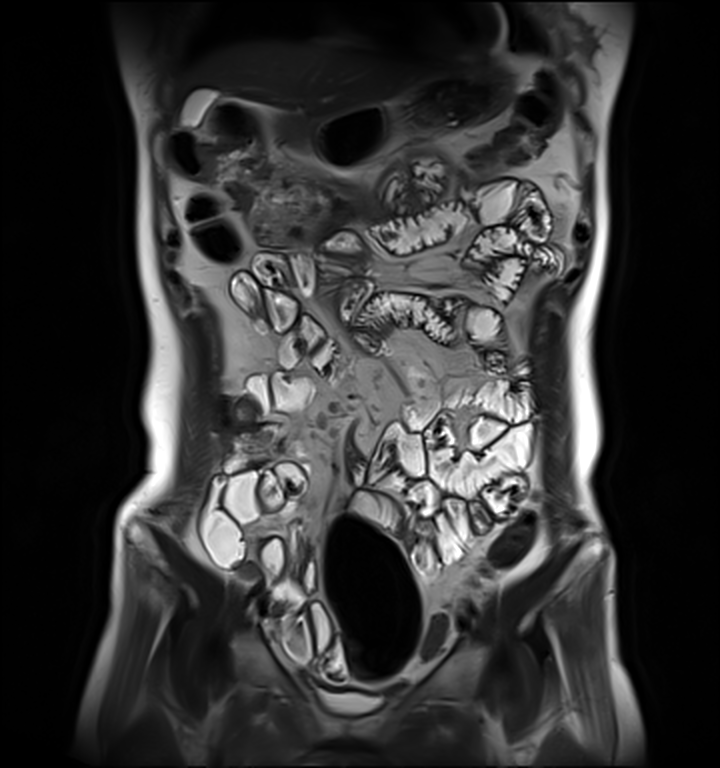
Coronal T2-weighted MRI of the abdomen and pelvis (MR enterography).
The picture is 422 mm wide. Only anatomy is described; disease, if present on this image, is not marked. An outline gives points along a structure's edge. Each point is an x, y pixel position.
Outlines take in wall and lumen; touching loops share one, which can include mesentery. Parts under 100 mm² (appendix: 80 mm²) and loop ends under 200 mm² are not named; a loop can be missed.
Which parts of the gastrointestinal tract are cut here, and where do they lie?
This slice shows the stomach on both sides, the small intestine on both sides, the ascending colon on the right side, the transverse colon on both sides and the sigmoid colon.
Stomach: outline (484, 68) (503, 68) (515, 80) (509, 105) (495, 119) (479, 127) (441, 135) (414, 135) (396, 129) (373, 159) (357, 169) (328, 165) (311, 149) (300, 149) (276, 133) (282, 118) (394, 100) (409, 102) (434, 80).
The small intestine lies in 2 separate regions: outline (410, 148) (433, 150) (454, 168) (478, 178) (511, 176) (531, 180) (541, 188) (553, 214) (551, 241) (565, 254) (563, 269) (528, 275) (505, 305) (492, 297) (477, 273) (462, 265) (462, 256) (478, 231) (477, 225) (466, 227) (441, 245) (411, 255) (400, 257) (376, 249) (367, 258) (367, 273) (378, 290) (417, 292) (432, 300) (465, 296) (503, 314) (513, 357) (525, 358) (531, 364) (537, 402) (533, 457) (525, 470) (529, 480) (527, 495) (507, 521) (478, 537) (461, 561) (448, 565) (431, 581) (418, 577) (404, 546) (391, 533) (348, 507) (354, 488) (346, 473) (344, 446) (353, 440) (359, 451) (369, 456) (386, 424) (400, 417) (404, 404) (412, 400) (439, 402) (464, 390) (475, 390) (492, 374) (482, 367) (467, 341) (444, 347) (413, 327) (394, 329) (387, 336) (385, 353) (368, 355) (354, 345) (334, 308) (323, 299) (310, 297) (302, 299) (301, 305) (337, 342) (341, 371) (328, 381) (312, 369) (307, 359) (302, 359) (285, 373) (288, 380) (294, 376) (311, 378) (317, 388) (313, 399) (301, 409) (270, 407) (265, 416) (279, 424) (285, 434) (287, 449) (275, 459) (295, 458) (294, 450) (299, 448) (311, 466) (309, 485) (293, 507) (266, 513) (243, 528) (249, 553) (243, 556) (241, 569) (220, 569) (206, 555) (196, 533) (196, 522) (208, 482) (228, 451) (226, 398) (241, 394) (242, 384) (250, 374) (269, 374) (280, 367) (276, 359) (278, 336) (260, 335) (252, 329) (250, 320) (228, 295) (230, 276) (247, 268) (254, 254) (262, 250) (309, 250) (306, 242) (319, 240) (342, 224) (363, 234) (366, 224) (383, 222) (386, 206) (372, 190) (380, 174) (403, 160), excluding the area inside outline (458, 408) (473, 408) (477, 410) (477, 415) (469, 422) (465, 430) (465, 435) (467, 436) (467, 445) (465, 447) (458, 445) (458, 436) (454, 427) (454, 410); outline (292, 530) (299, 530) (299, 551) (309, 554) (317, 568) (317, 587) (309, 599) (319, 600) (325, 606) (343, 642) (347, 675) (341, 681) (322, 677) (315, 665) (302, 667) (294, 663) (280, 647) (278, 618) (264, 615) (266, 590) (256, 579) (258, 560) (254, 550) (262, 538) (274, 534) (289, 538).
The ascending colon lies at outline (194, 194) (209, 194) (223, 204) (223, 215) (233, 222) (243, 240) (237, 263) (225, 267) (210, 263) (194, 247) (190, 224) (184, 217) (184, 204).
The transverse colon appears in 2 parts: outline (224, 106) (239, 106) (257, 118) (268, 166) (273, 164) (300, 180) (337, 178) (373, 192) (385, 206) (383, 221) (342, 223) (319, 239) (293, 247) (256, 245) (236, 198) (222, 185) (221, 173) (211, 181) (192, 181) (166, 159) (166, 146) (176, 132) (191, 132) (200, 146) (219, 144) (208, 124) (214, 112); outline (538, 70) (549, 70) (563, 88) (561, 125) (547, 140) (543, 153) (523, 167) (497, 171) (472, 167) (472, 150) (493, 146) (502, 132) (516, 125) (516, 102) (532, 87).
The sigmoid colon appears in 3 parts: outline (340, 514) (363, 518) (399, 546) (423, 600) (423, 631) (415, 655) (397, 675) (377, 683) (364, 683) (350, 675) (342, 628) (324, 593) (324, 536); outline (442, 610) (449, 616) (449, 633) (435, 655) (424, 657) (430, 618); outline (526, 508) (533, 510) (535, 517) (539, 518) (537, 539) (531, 551) (513, 569) (504, 569) (491, 577) (482, 575) (478, 564) (490, 542).